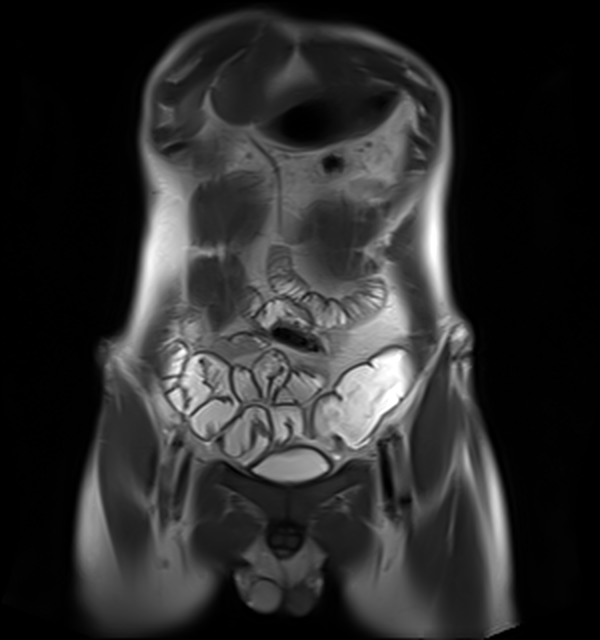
MR enterography, coronal T2-weighted HASTE.
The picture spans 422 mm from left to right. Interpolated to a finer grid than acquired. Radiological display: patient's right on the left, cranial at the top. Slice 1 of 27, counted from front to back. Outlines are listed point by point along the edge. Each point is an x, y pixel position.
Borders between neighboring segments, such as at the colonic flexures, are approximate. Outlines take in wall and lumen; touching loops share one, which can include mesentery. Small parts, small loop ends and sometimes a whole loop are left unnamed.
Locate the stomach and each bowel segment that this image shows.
Seen on this image: the stomach, the small intestine on both sides of the midline, the transverse colon on the patient's left, the descending colon on the patient's left and the sigmoid colon.
Stomach: outline 362,84 395,84 399,90 399,103 387,119 361,137 329,147 294,147 272,137 266,129 272,120 280,114 283,116 290,108 307,104 320,96 353,90.
Small intestine, 2 separate parts: outline 274,246 287,246 291,269 310,290 326,298 341,300 355,294 368,278 379,278 385,284 387,301 367,319 322,331 319,339 325,353 293,350 289,359 295,369 307,370 314,376 321,372 325,376 325,385 303,406 301,437 292,437 281,445 270,445 265,453 244,465 224,455 215,443 198,439 186,420 168,405 158,377 160,350 166,340 183,338 192,350 209,350 229,358 224,338 254,329 240,313 242,292 246,288 255,288 264,300 274,297 268,283 268,260; outline 190,314 195,314 201,324 201,333 195,341 182,331 182,322.
The transverse colon is seen at outline 330,150 337,152 347,160 347,169 339,175 335,171 322,171 320,169 322,156 329,154.
The descending colon lies at outline 380,346 403,346 417,360 417,377 409,386 405,401 380,371 376,358 370,355.
The sigmoid colon is seen at outline 368,356 375,358 379,371 399,394 399,409 375,430 365,445 355,449 336,449 327,439 312,437 310,412 314,400 332,387 340,370.